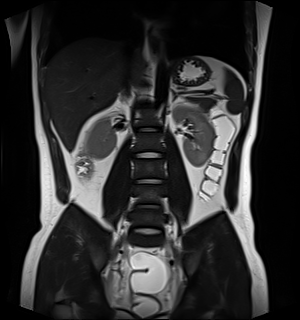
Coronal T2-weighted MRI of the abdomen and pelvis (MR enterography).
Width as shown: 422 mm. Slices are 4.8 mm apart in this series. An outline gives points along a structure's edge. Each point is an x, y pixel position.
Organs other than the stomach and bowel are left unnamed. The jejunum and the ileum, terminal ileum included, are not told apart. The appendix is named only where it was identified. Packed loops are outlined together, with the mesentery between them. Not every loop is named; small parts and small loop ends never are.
The stomach is seen at outline 190,57 199,58 207,64 211,70 209,79 197,86 185,86 175,83 173,81 173,77 176,65 183,59.
The ascending colon occupies outline 81,150 85,152 93,164 92,172 87,179 79,178 75,171 76,156.
The descending colon lies at outline 215,107 221,109 233,121 236,130 226,152 219,186 208,201 203,201 197,193 204,176 203,170 208,163 210,154 213,149 212,143 215,134 210,119 210,113.
The sigmoid colon lies at outline 138,251 145,251 152,254 151,260 148,265 148,269 132,270 130,267 128,263 128,258 133,253.
The rectum lies at outline 153,254 161,259 165,264 168,273 168,282 164,289 154,295 161,303 161,309 154,315 142,319 131,310 128,278 132,271 148,270.